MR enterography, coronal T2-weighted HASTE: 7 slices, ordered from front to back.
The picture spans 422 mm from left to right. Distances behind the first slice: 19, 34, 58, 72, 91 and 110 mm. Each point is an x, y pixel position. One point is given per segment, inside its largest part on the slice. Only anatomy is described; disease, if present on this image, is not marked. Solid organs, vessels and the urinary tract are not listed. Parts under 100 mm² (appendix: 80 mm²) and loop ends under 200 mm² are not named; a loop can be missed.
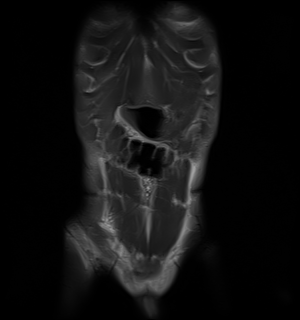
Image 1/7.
Stomach (148, 120), small intestine (117, 182), transverse colon (149, 160).
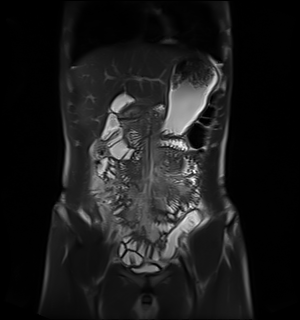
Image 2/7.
Stomach (191, 82), duodenum (160, 110), small intestine (100, 172), ascending colon (100, 151), transverse colon (113, 134), sigmoid colon (190, 221).
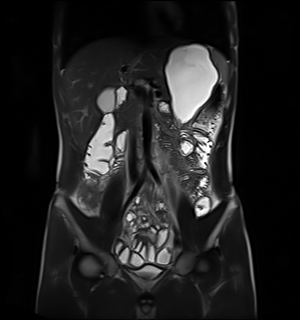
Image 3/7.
Stomach (191, 76), duodenum (120, 139), small intestine (129, 217), appendix (86, 207), cecum (90, 197), ascending colon (99, 150), transverse colon (204, 123), descending colon (206, 199), sigmoid colon (164, 257).
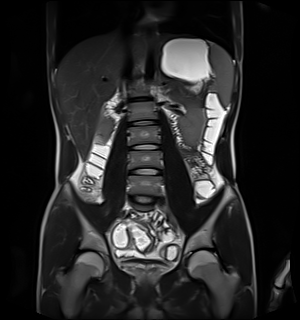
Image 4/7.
Stomach (186, 59), duodenum (109, 107), small intestine (193, 171), cecum (86, 184), ascending colon (94, 167), descending colon (216, 113), sigmoid colon (126, 235).
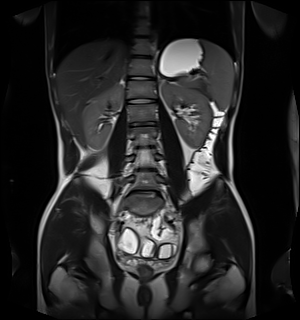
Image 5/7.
Stomach (182, 56), small intestine (154, 232), descending colon (198, 168), sigmoid colon (149, 250), rectum (145, 271).
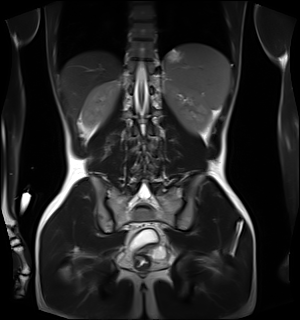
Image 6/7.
Stomach (174, 56), sigmoid colon (141, 238), rectum (141, 262).
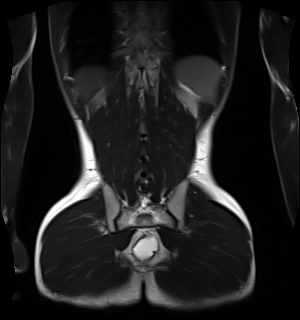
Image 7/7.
Rectum (147, 246).
Course from stomach to rectum: stomach on images 1, 2, 3, 4, 5 and 6; duodenum on images 2, 3 and 4; small intestine on images 1, 2, 3, 4 and 5; appendix on image 3; cecum on images 3 and 4; ascending colon on images 2, 3 and 4; transverse colon on images 1, 2 and 3; descending colon on images 3, 4 and 5; sigmoid colon on images 2, 3, 4, 5 and 6; rectum on images 5, 6 and 7.